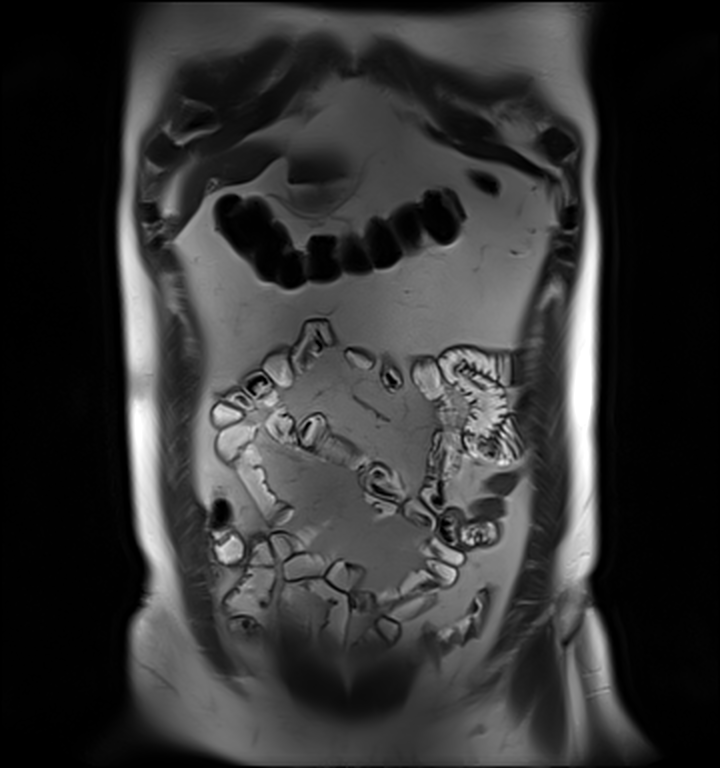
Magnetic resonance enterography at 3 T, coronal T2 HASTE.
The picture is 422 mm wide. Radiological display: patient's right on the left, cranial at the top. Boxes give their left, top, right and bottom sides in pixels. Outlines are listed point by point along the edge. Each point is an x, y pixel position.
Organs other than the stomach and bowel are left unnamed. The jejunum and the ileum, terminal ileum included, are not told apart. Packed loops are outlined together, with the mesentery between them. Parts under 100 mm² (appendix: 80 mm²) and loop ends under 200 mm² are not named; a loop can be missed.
This slice shows the small intestine on both sides of the midline, the cecum on the patient's right, the ascending colon on the patient's right, the transverse colon on both sides of the midline, the descending colon on the patient's left and the sigmoid colon on the patient's left.
{"small intestine": "outline (310, 318) (325, 318) (337, 341) (281, 392) (283, 405) (296, 420) (321, 412) (334, 434) (355, 444) (368, 458) (395, 470) (410, 492) (415, 492) (424, 479) (432, 432) (436, 429) (432, 404) (410, 379) (412, 358) (422, 354) (435, 356) (454, 344) (473, 344) (490, 350) (513, 350) (523, 360) (523, 379) (510, 387) (507, 395) (527, 447) (509, 468) (521, 470) (521, 479) (505, 498) (503, 535) (493, 547) (468, 551) (455, 585) (440, 589) (435, 605) (404, 621) (397, 643) (381, 649) (358, 641) (374, 619) (373, 613) (354, 615) (345, 643) (334, 645) (320, 637) (323, 605) (313, 610) (307, 633) (286, 631) (272, 605) (263, 616) (263, 633) (255, 639) (230, 633) (220, 607) (222, 596) (242, 573) (246, 536) (270, 528) (236, 474) (216, 457) (216, 430) (208, 421) (208, 410) (220, 392) (235, 386) (246, 372) (257, 368) (266, 352) (293, 344) (302, 324), excluding the area inside outline (454, 396) (459, 396) (461, 398) (461, 401) (463, 402) (463, 409) (460, 409) (456, 405), outline (260, 410) (265, 412) (261, 423) (252, 421) (248, 417) (252, 412) (259, 412), outline (260, 430) (280, 446) (299, 448) (351, 470) (363, 501) (378, 518) (401, 516) (414, 526) (425, 528) (429, 533) (417, 548) (421, 565) (410, 569) (397, 585) (364, 589) (366, 570) (359, 563) (341, 557) (328, 559) (312, 551) (316, 528) (306, 525) (288, 529) (296, 517) (296, 508) (278, 497) (268, 483) (264, 454) (258, 445) and outline (464, 462) (493, 464) (499, 468) (481, 484) (487, 495) (474, 499) (467, 509) (452, 505) (446, 499) (446, 484) (458, 475); outline (348, 346) (369, 350) (378, 360) (389, 356) (403, 372) (403, 385) (395, 391) (388, 391) (378, 377) (377, 365) (369, 371) (352, 367) (344, 359) (344, 350)", "cecum": "box left=208, top=516, right=245, bottom=565", "ascending colon": "box left=212, top=498, right=231, bottom=523", "transverse colon": "outline (428, 188) (451, 188) (465, 210) (467, 217) (461, 233) (451, 245) (438, 245) (424, 235) (423, 247) (417, 253) (404, 255) (389, 269) (374, 269) (365, 275) (344, 273) (333, 283) (308, 283) (291, 291) (260, 281) (216, 233) (212, 223) (212, 204) (224, 192) (261, 196) (285, 224) (295, 247) (303, 250) (312, 234) (363, 236) (372, 216) (387, 218) (396, 206) (419, 200); box left=468, top=170, right=501, bottom=197", "descending colon": "box left=466, top=586, right=493, bottom=639", "sigmoid colon": "outline (464, 614) (467, 616) (465, 643) (454, 643) (449, 648) (451, 651) (443, 653) (432, 651) (439, 650) (439, 645) (420, 643) (420, 626) (435, 626) (439, 634) (440, 630) (451, 628)"}